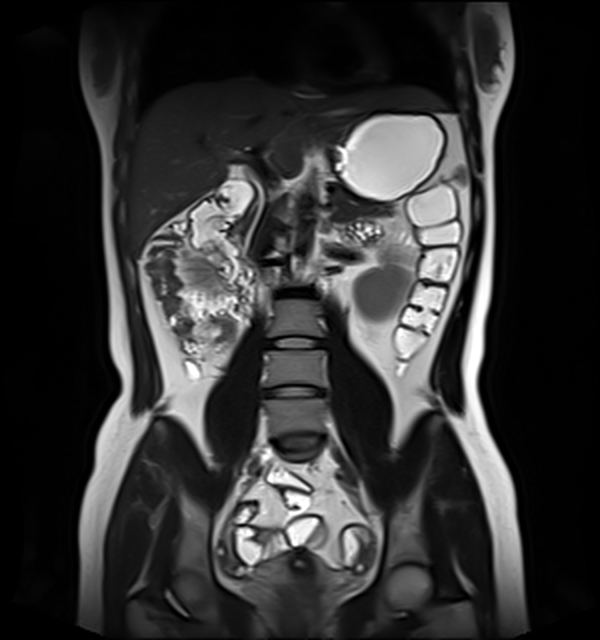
MR enterography, coronal T2-weighted HASTE.
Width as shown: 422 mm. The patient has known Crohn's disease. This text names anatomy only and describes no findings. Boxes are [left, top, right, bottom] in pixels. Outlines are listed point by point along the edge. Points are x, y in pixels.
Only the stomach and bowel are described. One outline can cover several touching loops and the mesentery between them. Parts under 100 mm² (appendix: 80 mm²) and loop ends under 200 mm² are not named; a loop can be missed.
Seen on this image: the stomach to the left of the midline, the duodenum to the right of the midline, the small intestine on both sides of the midline, the ascending colon to the right of the midline, the transverse colon to the right of the midline, the descending colon to the left of the midline and the sigmoid colon.
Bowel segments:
- Stomach: box [332, 112, 447, 203]
- Duodenum: outline 232,176 249,178 257,188 253,207 231,230 231,239 243,244 245,255 257,272 257,295 249,309 240,305 238,298 216,275 208,256 188,243 188,212
- Small intestine: outline 192,292 205,294 212,300 231,292 239,305 247,310 237,322 231,341 221,349 214,343 218,328 207,321 198,321 188,313 188,296; outline 240,498 257,500 259,513 253,523 270,530 283,528 285,539 293,549 260,561 253,567 244,565 232,549 232,530 226,525 228,514; outline 284,486 291,488 296,494 309,496 311,507 307,513 288,519 286,512 282,511 284,504 278,497 280,488; box [342, 218, 415, 247]
- Ascending colon: outline 162,226 165,226 171,245 177,252 175,273 183,282 181,297 189,317 195,322 193,335 203,344 203,353 195,360 203,368 201,377 197,379 182,373 180,369 180,362 186,356 182,355 176,343 178,338 166,323 162,308 154,297 150,278 144,269 150,240
- Transverse colon: outline 186,216 189,222 187,243 185,247 176,251 166,226 170,222
- Descending colon: outline 438,182 447,182 459,198 459,217 463,224 463,237 459,242 461,257 433,333 409,360 407,369 398,375 392,332 416,281 416,262 420,257 420,246 404,213 404,202 412,194
- Sigmoid colon: outline 270,462 272,466 289,470 309,482 315,488 313,493 294,491 287,485 272,487 264,479; box [284, 514, 327, 549]; box [336, 522, 373, 569]